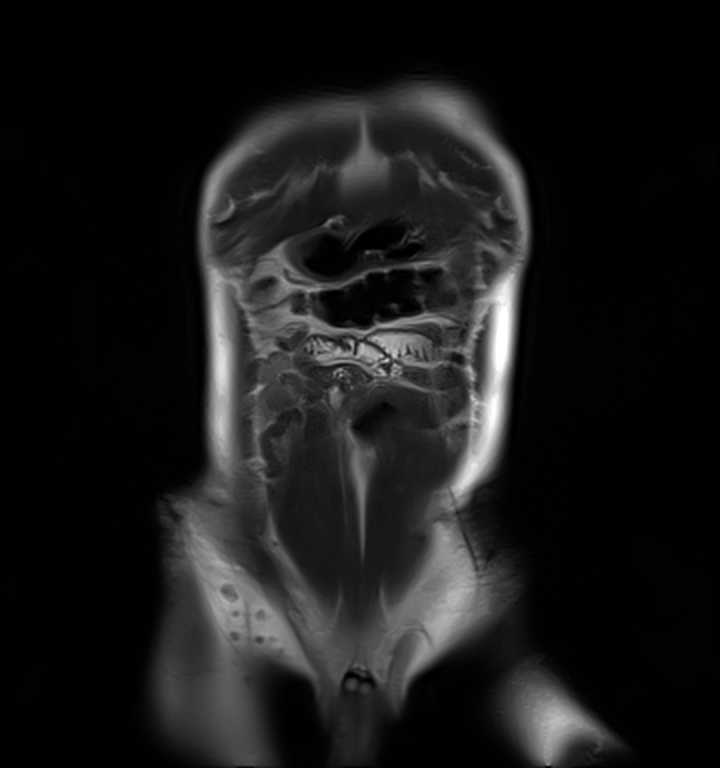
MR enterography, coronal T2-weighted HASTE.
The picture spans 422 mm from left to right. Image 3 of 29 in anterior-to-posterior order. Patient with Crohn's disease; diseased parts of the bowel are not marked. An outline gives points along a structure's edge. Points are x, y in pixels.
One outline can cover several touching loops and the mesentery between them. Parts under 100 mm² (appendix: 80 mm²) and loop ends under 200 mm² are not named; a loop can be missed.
Stomach: outline (438, 196) (457, 198) (467, 219) (441, 249) (423, 259) (368, 267) (339, 281) (312, 279) (300, 273) (288, 259) (290, 244) (310, 232) (333, 230) (351, 234) (384, 218) (411, 212) (416, 202).
The small intestine lies at outline (422, 324) (455, 324) (465, 332) (463, 343) (449, 348) (467, 358) (465, 365) (445, 359) (411, 362) (420, 370) (449, 366) (465, 380) (465, 405) (453, 419) (420, 427) (389, 407) (361, 417) (342, 413) (327, 431) (298, 429) (284, 433) (279, 440) (279, 471) (273, 477) (266, 475) (264, 424) (258, 415) (258, 398) (270, 384) (263, 379) (250, 379) (248, 372) (252, 364) (267, 362) (284, 351) (278, 345) (280, 336) (303, 328) (308, 334) (363, 338) (380, 328) (415, 328), not counting the area inside outline (386, 380) (409, 380) (414, 384) (433, 386) (441, 391) (424, 391) (423, 389) (406, 387) (405, 385) (384, 385) (380, 387) (380, 384).
The transverse colon lies at outline (424, 266) (445, 270) (455, 292) (453, 305) (378, 323) (369, 329) (332, 327) (313, 315) (296, 315) (285, 307) (270, 305) (298, 290) (339, 288) (370, 272).